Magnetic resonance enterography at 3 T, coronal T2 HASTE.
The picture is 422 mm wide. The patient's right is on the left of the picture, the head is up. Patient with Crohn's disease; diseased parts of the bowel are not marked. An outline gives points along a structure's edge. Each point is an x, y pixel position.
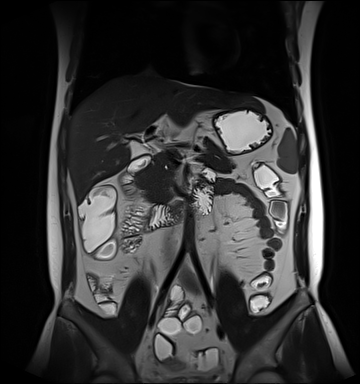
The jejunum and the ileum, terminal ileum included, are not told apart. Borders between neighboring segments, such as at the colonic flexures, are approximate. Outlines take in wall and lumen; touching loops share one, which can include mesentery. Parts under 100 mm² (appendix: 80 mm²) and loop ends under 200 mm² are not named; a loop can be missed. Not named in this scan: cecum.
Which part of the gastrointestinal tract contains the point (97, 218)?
Ascending colon.
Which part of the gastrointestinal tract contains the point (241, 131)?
Stomach.
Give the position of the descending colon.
Outline 266,292 268,292 272,298 269,305 259,312 251,312 248,306 249,297 256,293; outline 253,160 264,162 281,179 280,187 290,204 289,225 287,232 283,236 277,234 273,220 268,212 269,199 255,185 253,180 250,165 250,162.
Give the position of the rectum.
Outline 167,348 175,348 174,357 185,364 184,368 172,370 155,358 153,353 154,350.
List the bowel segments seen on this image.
Seen on this image: the stomach on the left side, the duodenum on both sides, the small intestine on both sides, the ascending colon on the right side, the descending colon on the left side, the sigmoid colon and the rectum.